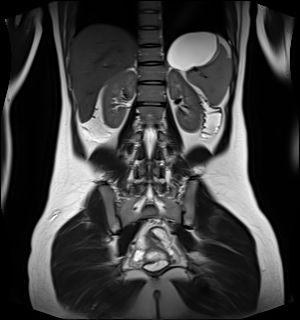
Magnetic resonance enterography at 3 T, coronal T2 HASTE.
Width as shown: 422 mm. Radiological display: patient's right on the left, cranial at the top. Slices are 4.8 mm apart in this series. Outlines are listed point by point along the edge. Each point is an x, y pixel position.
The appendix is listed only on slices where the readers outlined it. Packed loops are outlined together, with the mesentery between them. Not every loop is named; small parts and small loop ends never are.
The slice passes through the stomach on the left side, the ascending colon on the right side, the descending colon on the left side, the sigmoid colon and the rectum.
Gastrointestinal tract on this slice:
- Stomach: outline (193, 31) (208, 31) (215, 34) (218, 42) (216, 53) (207, 63) (186, 70) (180, 70) (170, 66) (166, 60) (166, 53) (169, 46) (178, 36)
- Ascending colon: outline (96, 106) (99, 107) (103, 122) (110, 133) (107, 140) (102, 143) (87, 140) (81, 132) (82, 124) (85, 123) (92, 116)
- Descending colon: outline (200, 94) (204, 97) (210, 106) (219, 107) (222, 113) (220, 126) (209, 141) (200, 136) (203, 121) (203, 109) (199, 96)
- Sigmoid colon: outline (154, 226) (159, 226) (165, 229) (169, 239) (169, 243) (167, 245) (148, 245) (145, 242) (144, 235) (147, 228)
- Rectum: outline (153, 246) (157, 246) (165, 250) (170, 261) (170, 263) (166, 267) (157, 272) (149, 272) (142, 268) (142, 265) (145, 262) (143, 258) (145, 251)